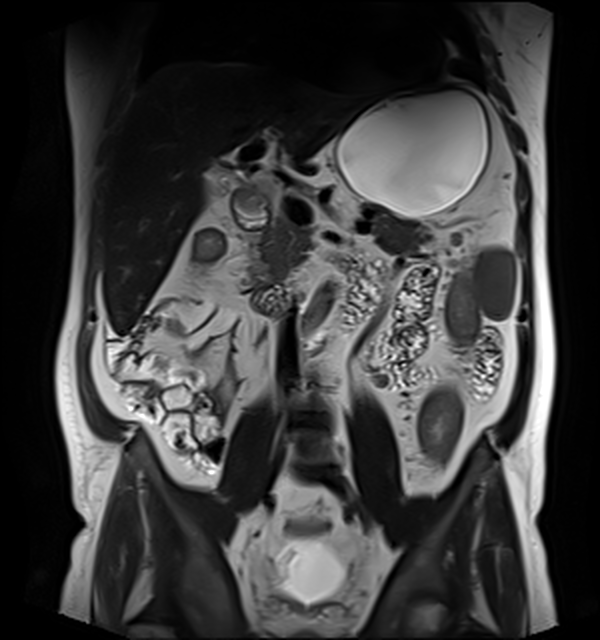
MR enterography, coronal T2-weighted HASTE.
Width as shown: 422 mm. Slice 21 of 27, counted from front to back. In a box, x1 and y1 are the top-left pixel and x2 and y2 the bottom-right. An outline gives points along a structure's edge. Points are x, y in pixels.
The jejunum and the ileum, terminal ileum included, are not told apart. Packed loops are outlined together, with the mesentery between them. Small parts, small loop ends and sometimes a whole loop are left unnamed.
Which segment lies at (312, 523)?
Sigmoid colon.
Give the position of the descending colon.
Box x1=416 y1=382 x2=465 y2=437; box x1=444 y1=274 x2=481 y2=345.
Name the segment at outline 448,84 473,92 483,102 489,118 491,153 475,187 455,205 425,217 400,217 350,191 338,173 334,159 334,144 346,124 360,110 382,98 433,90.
Stomach.
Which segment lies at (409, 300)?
Small intestine (jejunum and ileum).
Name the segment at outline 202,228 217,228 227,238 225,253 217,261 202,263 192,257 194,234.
Ascending colon.
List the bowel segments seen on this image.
Seen on this image: the stomach to the left of the midline, the duodenum on both sides of the midline, the small intestine (jejunum and ileum) on both sides of the midline, the ascending colon to the right of the midline, the descending colon to the left of the midline and the sigmoid colon.